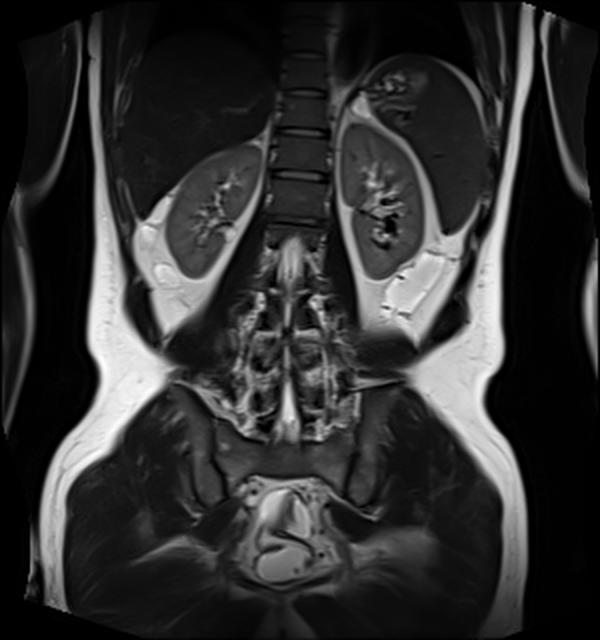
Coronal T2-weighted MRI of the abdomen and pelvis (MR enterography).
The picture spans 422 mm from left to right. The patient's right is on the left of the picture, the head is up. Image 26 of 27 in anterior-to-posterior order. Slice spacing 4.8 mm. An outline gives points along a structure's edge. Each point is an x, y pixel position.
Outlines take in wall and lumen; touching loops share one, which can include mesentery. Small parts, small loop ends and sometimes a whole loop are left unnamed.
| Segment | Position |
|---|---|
| stomach | outline (384, 66) (403, 66) (413, 76) (413, 87) (405, 105) (397, 111) (384, 111) (373, 119) (354, 115) (350, 109) (352, 98) |
| ascending colon | outline (164, 196) (171, 198) (171, 205) (159, 222) (159, 233) (153, 241) (144, 241) (140, 228) (150, 219); outline (160, 260) (169, 262) (177, 270) (175, 285) (162, 285) (154, 277) (152, 266) |
| descending colon | outline (426, 244) (443, 248) (451, 259) (435, 287) (425, 296) (413, 315) (388, 325) (382, 321) (378, 311) (384, 286) |
| sigmoid colon | outline (282, 486) (297, 491) (287, 494) (289, 503) (287, 509) (283, 510) (283, 523) (270, 529) (258, 519) (258, 504) (266, 492) |
| rectum | outline (290, 492) (299, 492) (309, 504) (313, 535) (307, 541) (313, 546) (315, 561) (305, 577) (287, 585) (270, 585) (258, 579) (252, 571) (252, 560) (258, 553) (254, 538) (260, 524) (275, 530) (284, 523) |